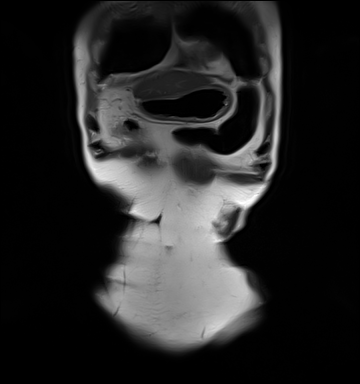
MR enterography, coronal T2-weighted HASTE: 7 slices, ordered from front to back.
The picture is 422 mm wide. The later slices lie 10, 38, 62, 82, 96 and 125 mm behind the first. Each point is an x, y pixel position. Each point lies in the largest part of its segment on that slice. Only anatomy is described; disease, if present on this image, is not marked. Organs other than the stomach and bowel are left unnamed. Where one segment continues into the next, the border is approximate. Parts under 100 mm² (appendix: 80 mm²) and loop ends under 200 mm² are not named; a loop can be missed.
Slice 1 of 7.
Stomach (207, 104), transverse colon (233, 134).
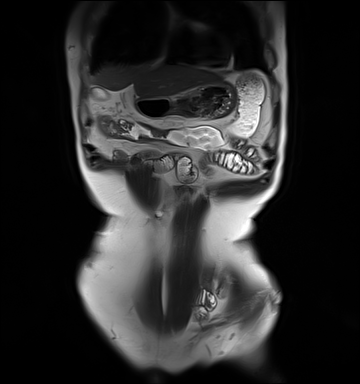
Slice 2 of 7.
Stomach (214, 101), small bowel (185, 159), transverse colon (206, 138), sigmoid colon (222, 282).
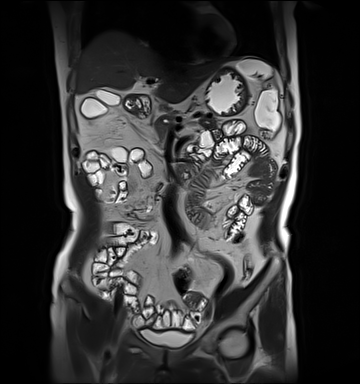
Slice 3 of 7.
Stomach (227, 94), duodenum (201, 149), small bowel (123, 230), transverse colon (90, 108), descending colon (266, 112), sigmoid colon (183, 282).
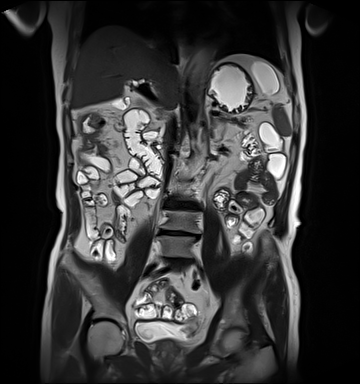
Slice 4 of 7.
Stomach (230, 85), duodenum (135, 120), small bowel (109, 257), ascending colon (92, 152), transverse colon (98, 121), descending colon (272, 143), sigmoid colon (172, 297).
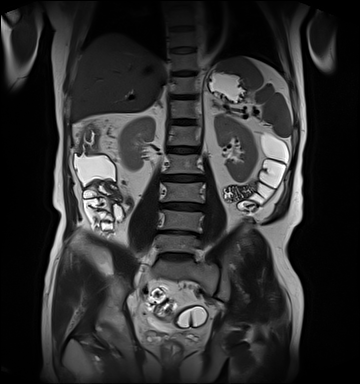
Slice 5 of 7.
Stomach (225, 85), small bowel (104, 226), appendix (129, 201), cecum (84, 182), ascending colon (89, 162), descending colon (276, 151), sigmoid colon (193, 317), rectum (174, 347).
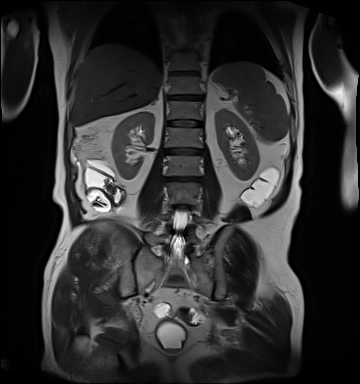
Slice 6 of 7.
Small bowel (104, 204), cecum (119, 197), ascending colon (96, 167), descending colon (261, 189), sigmoid colon (193, 317), rectum (171, 336).
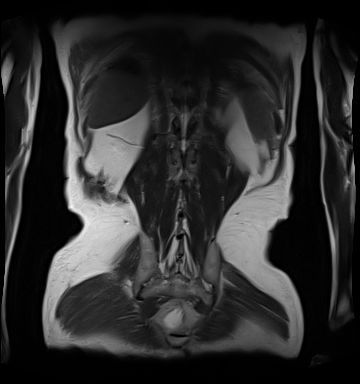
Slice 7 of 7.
Rectum (172, 319).
In order along the tract: stomach (slices 1, 2, 3, 4 and 5); duodenum (slices 3 and 4); small bowel (slices 2, 3, 4, 5 and 6); appendix (slice 5); cecum (slices 5 and 6); ascending colon (slices 4, 5 and 6); transverse colon (slices 1, 2, 3 and 4); descending colon (slices 3, 4, 5 and 6); sigmoid colon (slices 2, 3, 4, 5 and 6); rectum (slices 5, 6 and 7).